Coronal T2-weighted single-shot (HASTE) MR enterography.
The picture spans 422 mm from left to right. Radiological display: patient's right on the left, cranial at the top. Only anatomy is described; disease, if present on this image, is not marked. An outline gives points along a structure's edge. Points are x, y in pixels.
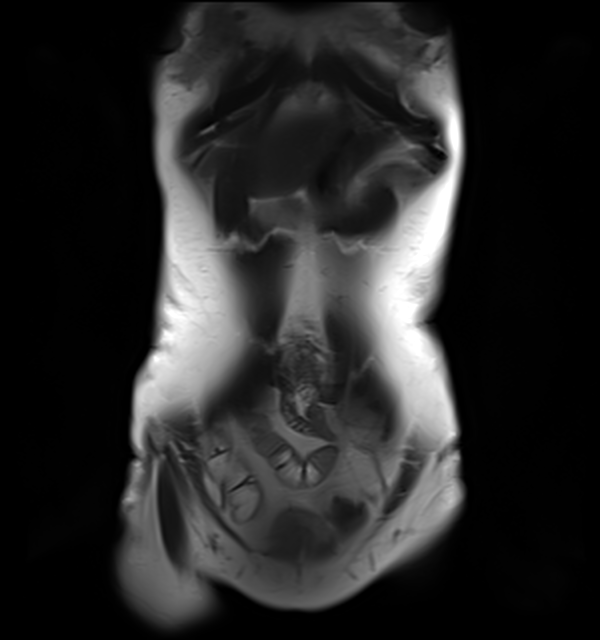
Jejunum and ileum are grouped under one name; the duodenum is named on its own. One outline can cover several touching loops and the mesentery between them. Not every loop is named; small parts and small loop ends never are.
This slice shows the stomach, the small intestine, the cecum on the right side and the sigmoid colon on the left side.
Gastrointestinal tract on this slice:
- Stomach: outline 350,128 385,130 389,134 389,141 347,180 341,195 335,201 320,201 310,191 312,178 324,158 334,149 336,140
- Small intestine: outline 222,432 231,440 231,445 236,450 245,454 263,490 263,501 259,509 251,519 243,523 236,523 230,517 224,496 206,469 206,456 213,460 230,449 230,440; outline 250,414 263,414 271,429 300,458 305,458 320,446 333,444 337,448 337,459 325,479 313,487 294,489 284,485 276,477 274,468 252,445 250,430 244,425; outline 302,342 309,342 315,350 315,379 319,387 337,392 335,403 323,404 327,425 333,432 331,441 290,429 280,413 282,384 292,379 294,350, not counting the area inside outline 298,402 301,402 303,404 303,411 300,411 300,408 298,407
- Cecum: outline 210,432 221,432 229,440 229,449 213,459 202,449 204,436
- Sigmoid colon: outline 334,498 345,498 356,504 361,502 367,508 365,523 353,531 344,531 336,525 332,519